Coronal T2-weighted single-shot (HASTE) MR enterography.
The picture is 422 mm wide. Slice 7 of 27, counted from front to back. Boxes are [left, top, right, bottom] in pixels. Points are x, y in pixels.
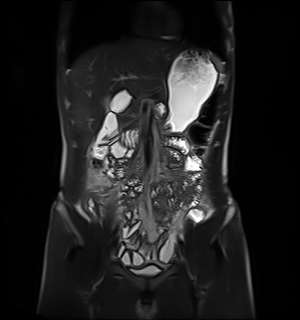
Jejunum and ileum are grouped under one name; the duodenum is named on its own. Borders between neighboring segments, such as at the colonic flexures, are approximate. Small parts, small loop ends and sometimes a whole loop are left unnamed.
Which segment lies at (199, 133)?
Transverse colon.
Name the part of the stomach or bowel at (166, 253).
Sigmoid colon.
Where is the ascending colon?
Box [88, 125, 108, 169].
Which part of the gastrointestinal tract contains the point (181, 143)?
Small intestine (jejunum and ileum).
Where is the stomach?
Box [163, 48, 218, 134].
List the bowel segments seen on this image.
The slice passes through the stomach on the left side, the duodenum, the small intestine (jejunum and ileum) on both sides, the cecum on the right side, the ascending colon on the right side, the transverse colon on both sides and the sigmoid colon on the left side.